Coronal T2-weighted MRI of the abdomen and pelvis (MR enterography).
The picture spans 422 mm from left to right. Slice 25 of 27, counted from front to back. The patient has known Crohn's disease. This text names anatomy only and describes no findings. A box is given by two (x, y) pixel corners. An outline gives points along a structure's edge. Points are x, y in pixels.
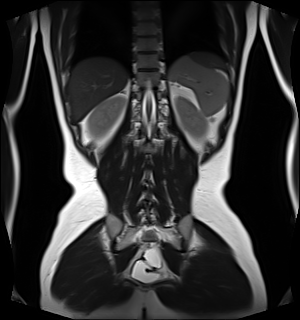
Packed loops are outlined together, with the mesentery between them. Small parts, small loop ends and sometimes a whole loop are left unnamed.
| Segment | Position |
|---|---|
| rectum | box (130, 247)-(162, 284) |